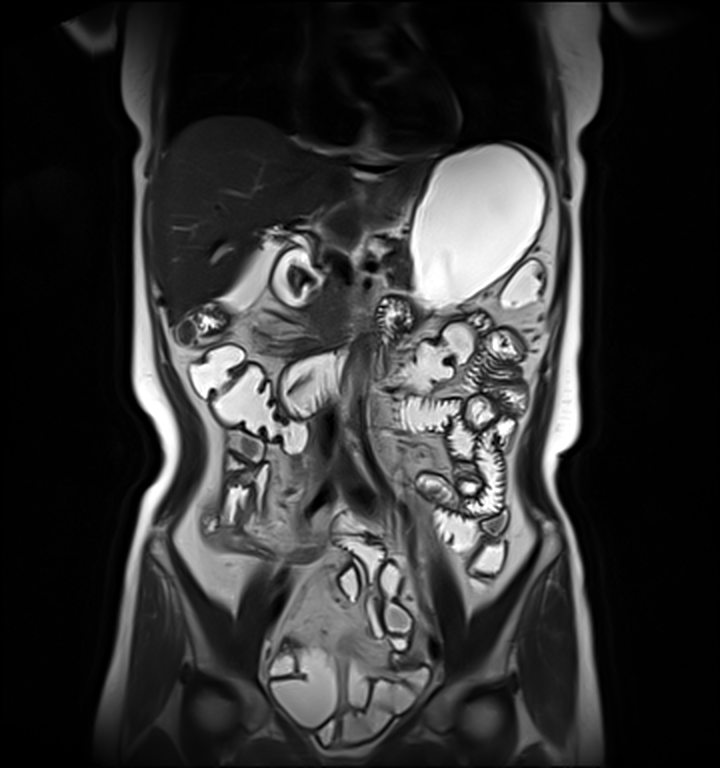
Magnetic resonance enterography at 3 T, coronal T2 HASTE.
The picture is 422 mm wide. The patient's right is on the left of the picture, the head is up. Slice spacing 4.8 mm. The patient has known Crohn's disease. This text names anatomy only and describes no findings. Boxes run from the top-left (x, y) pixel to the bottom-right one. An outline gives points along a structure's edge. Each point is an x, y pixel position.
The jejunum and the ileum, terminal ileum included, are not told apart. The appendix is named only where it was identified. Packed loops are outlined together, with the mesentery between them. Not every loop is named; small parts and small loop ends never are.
The slice passes through the stomach on the left side, the duodenum on both sides, the small intestine on both sides, the appendix on the right side, the cecum on the right side, the ascending colon on the right side, the transverse colon on both sides, the descending colon on the left side and the sigmoid colon.
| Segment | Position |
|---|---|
| stomach | box (406, 142) to (549, 313) |
| duodenum | box (268, 228) to (325, 311); box (276, 346) to (349, 421); box (354, 292) to (419, 381) |
| small intestine | outline 258,460 269,460 273,468 269,517 263,523 258,523 254,517 254,486 242,471; box (268, 638) to (433, 747); outline 350,502 355,517 385,542 385,555 373,576 375,581 368,583 355,601 344,599 334,583 352,554 332,541 332,520; outline 370,592 377,594 377,609 385,634 385,643 379,647 366,613; outline 480,306 491,312 494,322 515,326 529,346 525,361 519,364 521,377 529,386 529,405 519,418 519,429 505,458 503,505 479,522 485,541 475,551 460,555 438,539 430,521 430,502 416,493 412,481 420,468 433,468 452,481 454,464 444,449 442,436 404,435 396,421 396,406 404,396 433,398 442,384 451,382 472,361 478,334 468,329 468,314 |
| appendix | outline 242,530 247,530 277,559 266,561 238,553 236,546; box (286, 546) to (323, 565) |
| cecum | box (198, 470) to (253, 553) |
| ascending colon | outline 236,428 265,440 269,453 220,479 224,430 |
| transverse colon | outline 208,302 217,302 229,314 227,339 243,344 243,351 275,380 283,411 294,420 307,420 309,435 301,453 286,455 239,427 224,429 194,395 184,368 190,360 197,360 200,352 195,347 180,349 174,345 172,330 180,316; outline 454,316 469,318 467,329 477,334 475,355 469,363 456,369 447,383 440,383 433,393 406,397 402,391 402,378 396,375 398,364 414,353 414,346 420,338 433,336 444,320; box (498, 256) to (549, 311) |
| descending colon | outline 502,506 507,506 511,512 511,521 505,530 509,540 507,567 493,580 489,591 480,593 470,587 464,564 468,554 486,541 486,532 480,527 480,522 499,512 |
| sigmoid colon | box (376, 558) to (415, 665) |